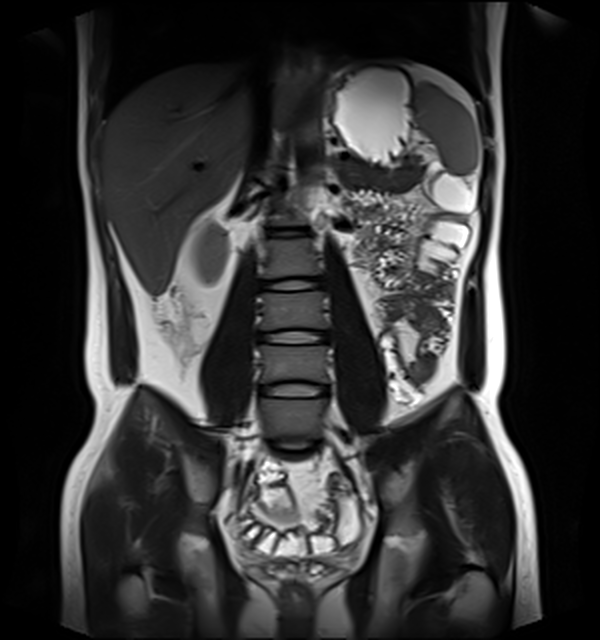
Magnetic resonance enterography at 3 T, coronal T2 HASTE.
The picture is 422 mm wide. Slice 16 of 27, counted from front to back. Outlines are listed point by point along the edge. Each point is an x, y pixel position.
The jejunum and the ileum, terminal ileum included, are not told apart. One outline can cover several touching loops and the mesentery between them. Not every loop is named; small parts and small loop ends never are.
Seen on this image: the stomach on the patient's left, the small bowel on both sides of the midline, the descending colon on the patient's left, the sigmoid colon and the rectum.
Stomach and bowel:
- Stomach: outline (366, 64) (401, 66) (413, 80) (415, 115) (411, 139) (391, 167) (362, 161) (342, 145) (328, 121) (332, 92) (342, 74)
- Small bowel: outline (326, 496) (333, 498) (337, 508) (337, 547) (329, 553) (317, 557) (274, 557) (258, 553) (238, 537) (234, 516) (240, 506) (249, 506) (256, 520) (280, 532) (296, 526) (315, 530) (320, 523) (316, 514) (322, 517) (318, 510); outline (334, 472) (341, 474) (343, 478) (341, 487) (337, 489) (330, 487) (328, 483) (330, 474); outline (358, 188) (397, 194) (419, 204) (425, 212) (427, 217) (423, 227) (415, 232) (413, 267) (418, 272) (435, 276) (448, 266) (457, 268) (449, 341) (439, 356) (433, 379) (425, 387) (410, 381) (408, 365) (416, 359) (416, 348) (422, 334) (405, 319) (384, 327) (374, 304) (386, 292) (372, 281) (365, 269) (352, 263) (352, 236) (356, 222) (346, 211) (346, 198)
- Descending colon: outline (388, 326) (399, 326) (403, 330) (409, 381) (414, 386) (423, 388) (421, 397) (413, 403) (400, 401) (386, 381) (388, 368) (380, 357) (378, 332); outline (432, 162) (441, 162) (452, 174) (475, 174) (479, 185) (477, 207) (469, 216) (471, 237) (467, 245) (455, 263) (435, 275) (428, 275) (414, 267) (414, 258) (416, 240) (422, 233) (426, 218) (438, 211) (422, 191) (422, 186) (428, 181) (424, 170)
- Sigmoid colon: outline (266, 456) (277, 460) (275, 465) (285, 470) (285, 479) (293, 488) (297, 513) (291, 519) (270, 517) (254, 501) (254, 476) (262, 473) (262, 460); outline (344, 480) (357, 498) (363, 531) (357, 541) (342, 547) (336, 543) (338, 508) (334, 498) (330, 497) (328, 484) (330, 488) (337, 490) (342, 487)
- Rectum: outline (288, 580) (299, 580) (313, 586) (315, 590) (315, 599) (311, 604) (313, 609) (303, 619) (288, 619) (282, 613) (278, 590)